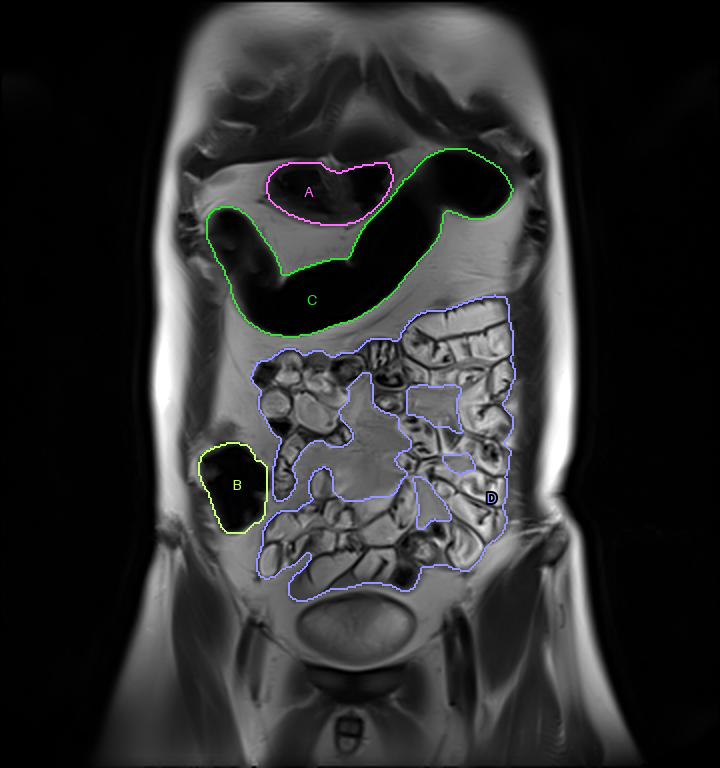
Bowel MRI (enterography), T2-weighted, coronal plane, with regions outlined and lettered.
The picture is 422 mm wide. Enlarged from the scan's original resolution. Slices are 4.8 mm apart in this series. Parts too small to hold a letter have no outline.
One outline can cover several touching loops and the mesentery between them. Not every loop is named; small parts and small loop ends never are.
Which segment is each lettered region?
A: stomach
B: cecum
C: transverse colon
D: small intestine (jejunum and ileum)